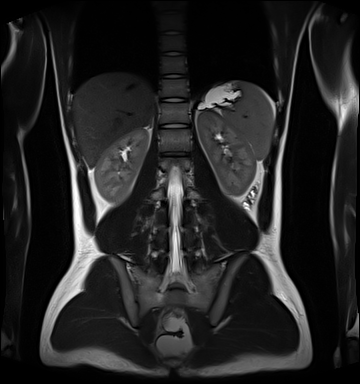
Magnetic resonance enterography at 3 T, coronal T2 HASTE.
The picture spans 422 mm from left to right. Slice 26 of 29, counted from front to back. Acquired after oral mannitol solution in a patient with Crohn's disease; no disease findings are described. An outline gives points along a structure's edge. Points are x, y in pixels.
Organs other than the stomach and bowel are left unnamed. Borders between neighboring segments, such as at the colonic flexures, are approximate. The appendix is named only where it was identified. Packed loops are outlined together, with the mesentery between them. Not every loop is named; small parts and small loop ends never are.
This slice shows the stomach on the left side, the descending colon on the left side, the sigmoid colon and the rectum.
{"stomach": "outline 226,81 236,82 242,91 242,96 234,104 234,106 231,108 199,110 197,105 206,91 212,86", "descending colon": "outline 255,185 258,186 258,190 254,198 254,202 249,209 245,209 242,206 242,201 250,189", "sigmoid colon": "outline 169,309 171,309 173,312 179,313 184,318 190,327 188,332 167,332 161,327 162,315 167,312", "rectum": "outline 165,332 189,333 194,345 193,349 181,357 163,357 155,349 154,342 160,334"}